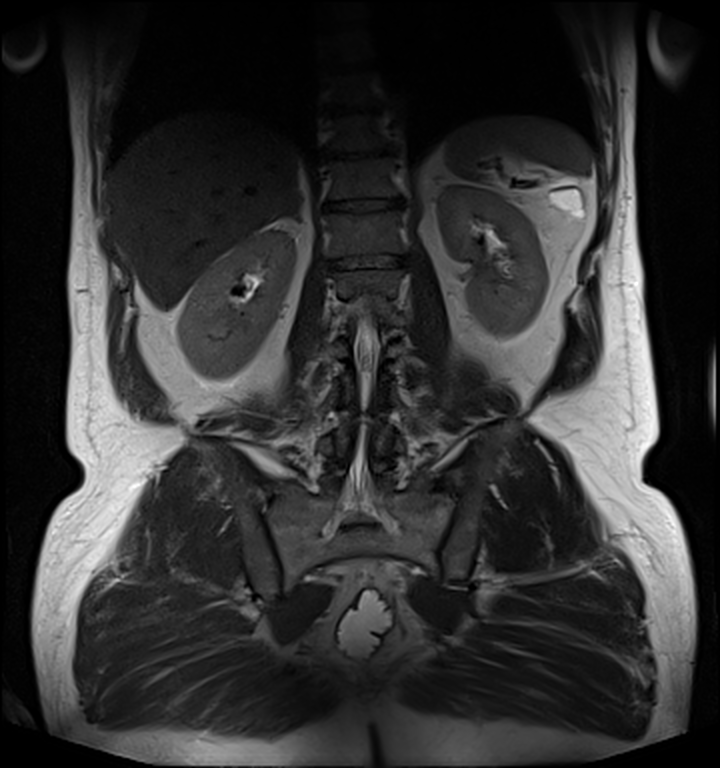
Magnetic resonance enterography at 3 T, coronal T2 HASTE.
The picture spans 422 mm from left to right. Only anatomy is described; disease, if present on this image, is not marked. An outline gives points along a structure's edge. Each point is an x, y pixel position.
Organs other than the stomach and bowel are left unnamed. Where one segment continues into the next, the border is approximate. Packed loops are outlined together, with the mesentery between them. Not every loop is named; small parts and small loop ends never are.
Seen on this image: the descending colon on the left side and the rectum.
The descending colon occupies outline 576,184 585,194 585,213 581,221 550,207 544,191 546,188 573,188.
The rectum lies at outline 370,584 391,606 395,623 381,649 369,661 342,657 336,651 334,620.